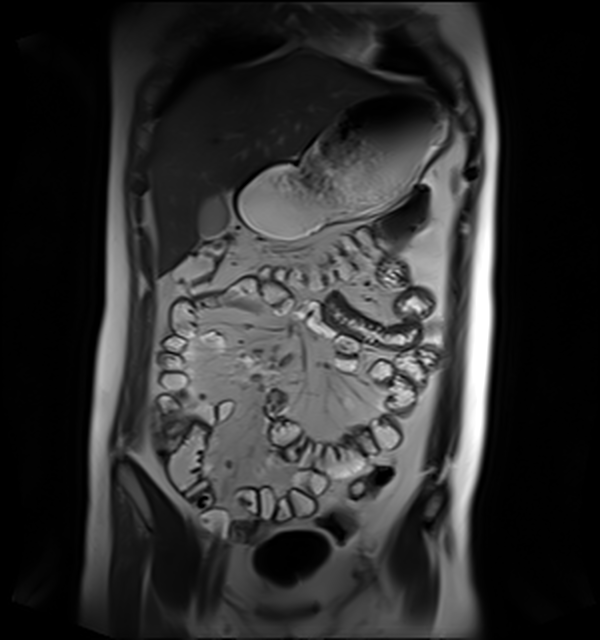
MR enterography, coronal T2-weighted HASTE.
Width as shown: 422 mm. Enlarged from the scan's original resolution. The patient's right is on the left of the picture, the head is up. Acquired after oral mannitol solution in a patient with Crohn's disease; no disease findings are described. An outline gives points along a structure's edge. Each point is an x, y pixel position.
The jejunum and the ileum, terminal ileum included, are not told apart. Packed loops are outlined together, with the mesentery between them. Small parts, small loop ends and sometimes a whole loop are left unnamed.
This slice shows the stomach on both sides of the midline, the small intestine on both sides of the midline, the transverse colon on both sides of the midline and the sigmoid colon.
{"stomach": "outline (396, 84) (421, 88) (437, 96) (447, 108) (453, 126) (451, 145) (427, 168) (419, 185) (401, 201) (365, 219) (328, 225) (293, 243) (264, 239) (236, 217) (232, 198) (244, 180) (268, 164) (295, 160) (310, 140) (350, 104) (380, 88)", "small intestine": "outline (384, 256) (403, 260) (409, 266) (411, 283) (431, 290) (435, 296) (435, 309) (427, 321) (441, 326) (441, 355) (437, 367) (427, 378) (425, 389) (419, 392) (409, 415) (391, 416) (403, 432) (403, 441) (399, 447) (372, 457) (363, 471) (347, 479) (332, 479) (329, 487) (317, 498) (317, 511) (311, 517) (294, 517) (281, 525) (270, 523) (265, 526) (263, 537) (253, 545) (226, 543) (208, 533) (198, 521) (196, 508) (170, 485) (162, 467) (168, 450) (158, 431) (158, 416) (154, 411) (154, 398) (164, 391) (158, 383) (160, 368) (156, 354) (160, 340) (170, 331) (170, 304) (178, 296) (187, 296) (188, 292) (195, 294) (202, 288) (223, 290) (240, 276) (257, 272) (260, 278) (273, 278) (287, 286) (296, 300) (323, 300) (337, 290) (364, 316) (389, 326) (400, 321) (392, 311) (394, 298) (400, 290) (384, 287) (376, 279) (376, 264), excluding the area inside outline (256, 300) (267, 304) (274, 316) (291, 316) (314, 336) (329, 340) (335, 354) (333, 365) (342, 374) (353, 374) (358, 369) (364, 346) (395, 353) (391, 359) (374, 359) (367, 368) (367, 377) (385, 390) (383, 407) (387, 413) (367, 423) (354, 425) (335, 443) (312, 439) (297, 421) (286, 415) (288, 396) (285, 391) (270, 387) (265, 392) (263, 415) (267, 420) (265, 437) (271, 446) (269, 459) (277, 456) (288, 464) (295, 464) (295, 471) (291, 474) (291, 485) (281, 495) (271, 485) (238, 487) (235, 499) (249, 517) (234, 519) (225, 507) (216, 505) (212, 482) (204, 473) (204, 456) (214, 428) (234, 413) (236, 404) (233, 399) (222, 399) (213, 405) (202, 405) (197, 413) (182, 415) (190, 383) (190, 376) (184, 369) (184, 352) (194, 338) (218, 350) (226, 347) (226, 338) (217, 329) (198, 333) (198, 320) (204, 310) (224, 306) (249, 310)", "transverse colon": "outline (224, 234) (233, 234) (233, 245) (217, 266) (211, 281) (188, 287) (170, 277) (170, 272) (190, 252) (195, 252) (206, 236) (213, 238); outline (422, 184) (431, 188) (429, 225) (403, 249) (384, 253) (373, 269) (362, 271) (353, 279) (336, 283) (323, 291) (312, 291) (307, 287) (294, 289) (275, 277) (258, 275) (262, 266) (327, 262) (340, 234) (381, 216)", "sigmoid colon": "outline (282, 530) (317, 530) (325, 534) (331, 544) (327, 561) (313, 575) (293, 587) (276, 587) (262, 579) (252, 567) (254, 548); outline (334, 506) (349, 506) (355, 510) (357, 529) (345, 545) (338, 545) (327, 531) (314, 523) (318, 516); outline (380, 464) (393, 464) (393, 479) (373, 499) (359, 503) (350, 501) (346, 497) (348, 484)"}